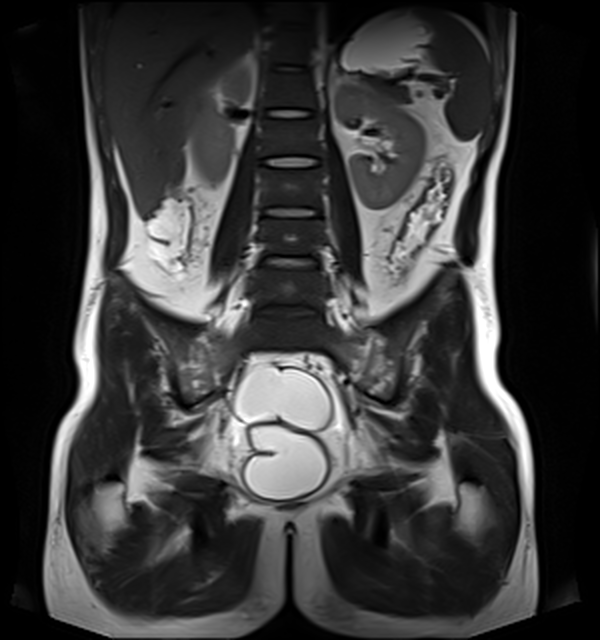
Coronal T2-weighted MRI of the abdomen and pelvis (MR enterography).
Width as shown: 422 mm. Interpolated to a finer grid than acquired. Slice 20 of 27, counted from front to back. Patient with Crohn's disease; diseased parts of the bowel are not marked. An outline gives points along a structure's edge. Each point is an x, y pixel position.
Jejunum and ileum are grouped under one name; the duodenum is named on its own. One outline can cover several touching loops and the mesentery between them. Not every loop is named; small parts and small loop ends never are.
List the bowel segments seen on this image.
The slice passes through the stomach on the patient's left, the small intestine on the patient's right, the ascending colon on the patient's right, the descending colon on the patient's left, the sigmoid colon and the rectum.
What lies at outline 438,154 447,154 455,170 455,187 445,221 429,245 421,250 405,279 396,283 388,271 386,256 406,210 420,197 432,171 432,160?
Descending colon.
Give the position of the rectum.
Outline 276,366 295,366 319,378 331,392 335,404 333,423 319,432 331,454 331,475 321,489 293,501 260,499 252,495 240,479 240,466 250,453 246,424 269,422 276,415 280,379.
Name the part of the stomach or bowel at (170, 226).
Ascending colon.
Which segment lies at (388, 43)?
Stomach.
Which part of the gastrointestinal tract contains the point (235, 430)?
Small intestine.